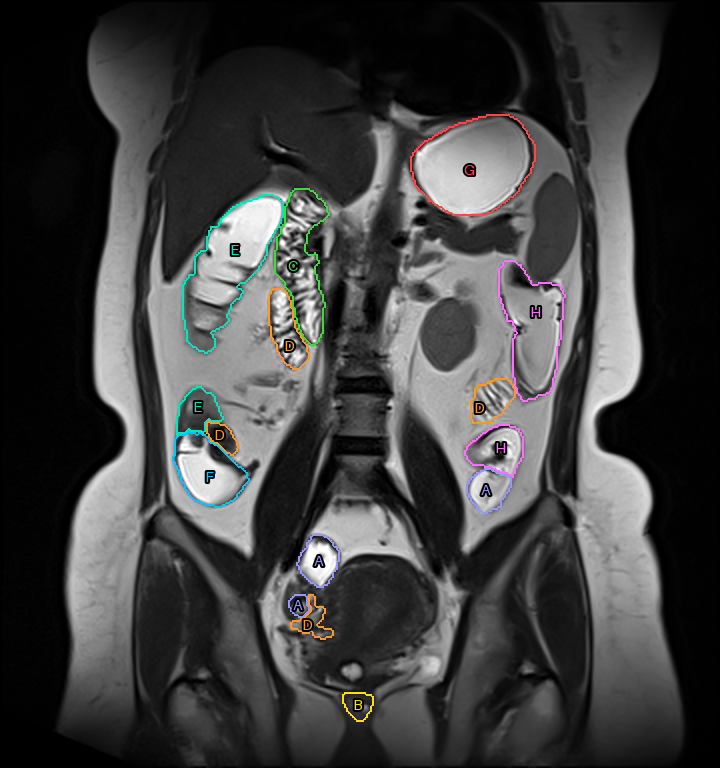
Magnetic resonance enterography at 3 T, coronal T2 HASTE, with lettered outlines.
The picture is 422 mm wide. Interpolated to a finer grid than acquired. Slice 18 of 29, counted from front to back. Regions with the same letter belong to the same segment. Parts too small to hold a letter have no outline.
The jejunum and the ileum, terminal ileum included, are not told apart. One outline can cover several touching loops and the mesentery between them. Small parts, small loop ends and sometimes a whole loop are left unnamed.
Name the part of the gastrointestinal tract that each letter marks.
A: sigmoid colon
B: rectum
C: duodenum
D: small bowel
E: ascending colon
F: cecum
G: stomach
H: descending colon